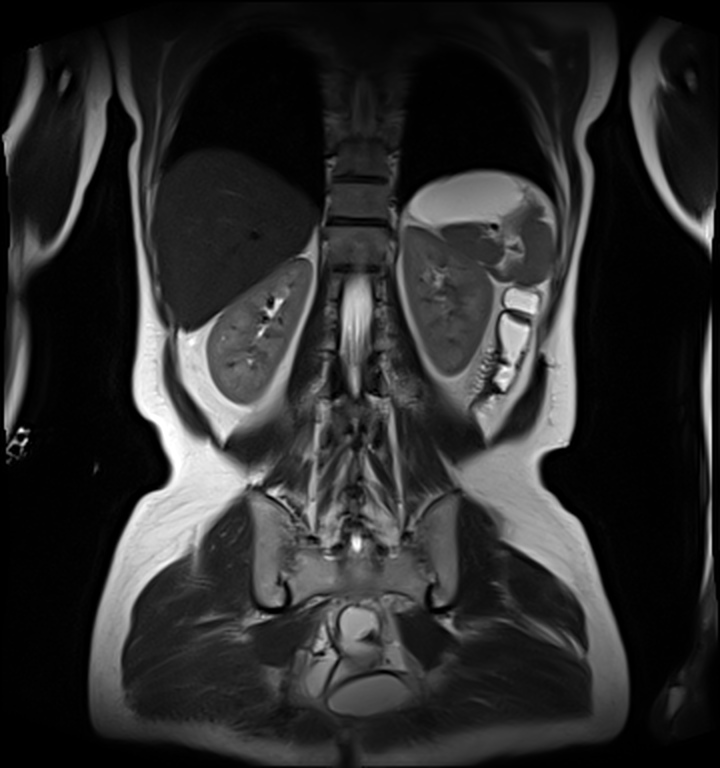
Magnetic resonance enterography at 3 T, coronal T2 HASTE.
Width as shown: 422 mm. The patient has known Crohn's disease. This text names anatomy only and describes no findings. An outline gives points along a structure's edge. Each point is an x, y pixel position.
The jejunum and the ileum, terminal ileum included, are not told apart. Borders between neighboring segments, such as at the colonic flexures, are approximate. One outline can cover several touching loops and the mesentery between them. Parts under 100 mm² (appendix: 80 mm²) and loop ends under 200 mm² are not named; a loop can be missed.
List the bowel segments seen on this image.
The slice passes through the stomach on the left side, the small intestine (jejunum and ileum) on both sides, the descending colon on the left side, the sigmoid colon and the rectum.
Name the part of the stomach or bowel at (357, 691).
Rectum.
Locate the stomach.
Outline 478,170 515,172 525,184 525,199 493,223 450,223 437,231 414,223 406,215 406,196 418,184.
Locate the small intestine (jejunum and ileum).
Outline 336,604 339,611 335,614 335,625 339,629 335,632 337,655 331,679 323,693 312,695 304,679 304,650 320,618; outline 386,640 399,642 399,655 407,664 405,675 396,677 393,669 378,667 378,662 384,655 382,644; outline 486,344 495,348 495,373 485,387 474,393 468,387 468,372.
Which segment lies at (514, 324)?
Descending colon.